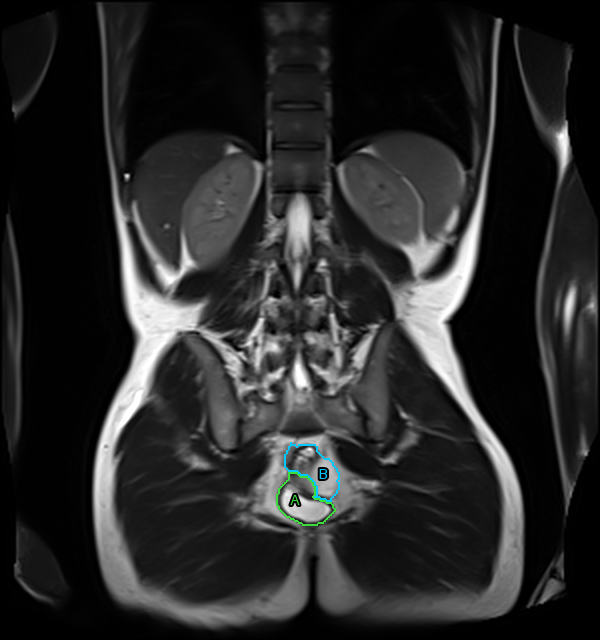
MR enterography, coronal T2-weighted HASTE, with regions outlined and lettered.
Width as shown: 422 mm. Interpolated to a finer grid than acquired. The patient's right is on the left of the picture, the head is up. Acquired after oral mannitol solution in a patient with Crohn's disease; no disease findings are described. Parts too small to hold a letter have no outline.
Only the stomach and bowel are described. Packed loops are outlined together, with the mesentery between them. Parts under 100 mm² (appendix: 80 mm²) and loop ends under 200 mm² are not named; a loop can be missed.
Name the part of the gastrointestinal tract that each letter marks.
A: rectum
B: sigmoid colon